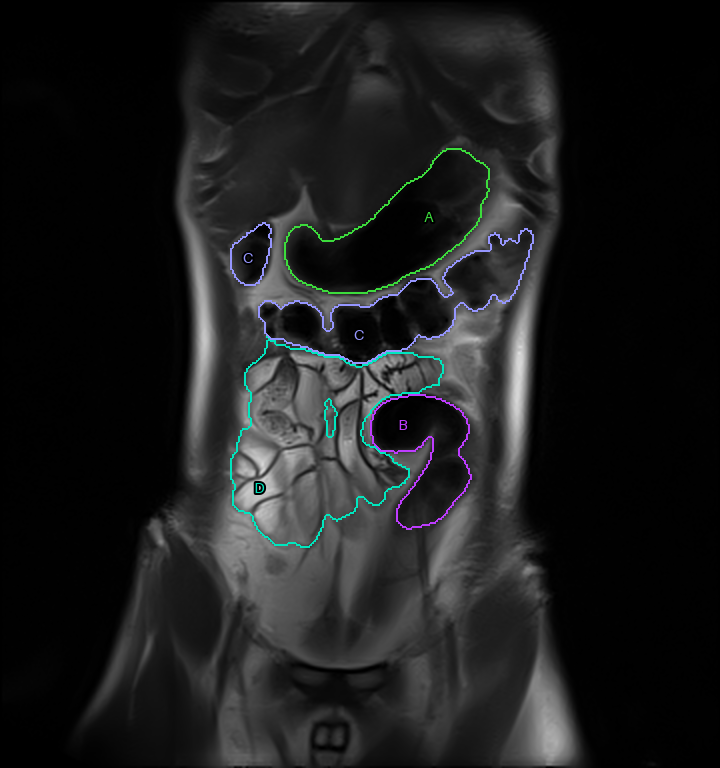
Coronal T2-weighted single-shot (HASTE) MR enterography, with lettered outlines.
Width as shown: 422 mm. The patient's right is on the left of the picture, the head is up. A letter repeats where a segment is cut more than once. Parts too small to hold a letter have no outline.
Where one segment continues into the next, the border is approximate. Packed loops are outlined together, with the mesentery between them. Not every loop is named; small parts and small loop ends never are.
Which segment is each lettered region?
A: stomach
B: sigmoid colon
C: transverse colon
D: small intestine